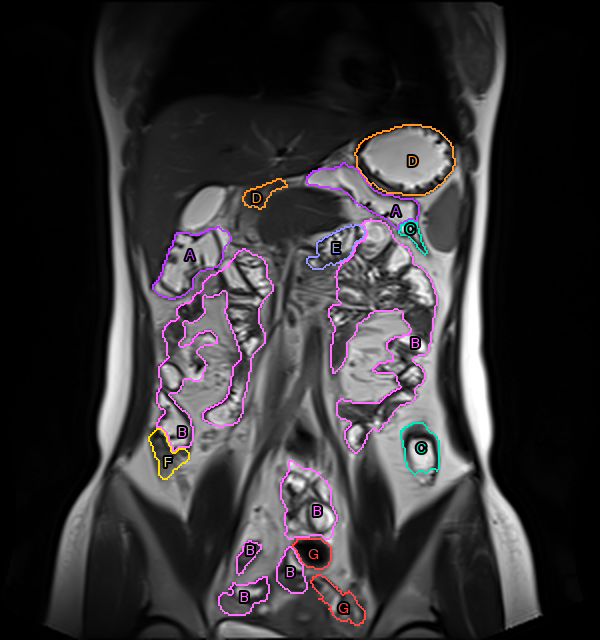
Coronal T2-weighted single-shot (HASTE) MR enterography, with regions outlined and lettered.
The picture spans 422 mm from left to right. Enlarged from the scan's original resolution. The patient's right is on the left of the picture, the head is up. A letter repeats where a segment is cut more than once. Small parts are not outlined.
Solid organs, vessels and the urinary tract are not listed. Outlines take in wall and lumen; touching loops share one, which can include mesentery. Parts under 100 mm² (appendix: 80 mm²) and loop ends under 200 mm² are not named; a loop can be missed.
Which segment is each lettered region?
A: transverse colon
B: small intestine
C: descending colon
D: stomach
E: duodenum
F: ascending colon
G: sigmoid colon